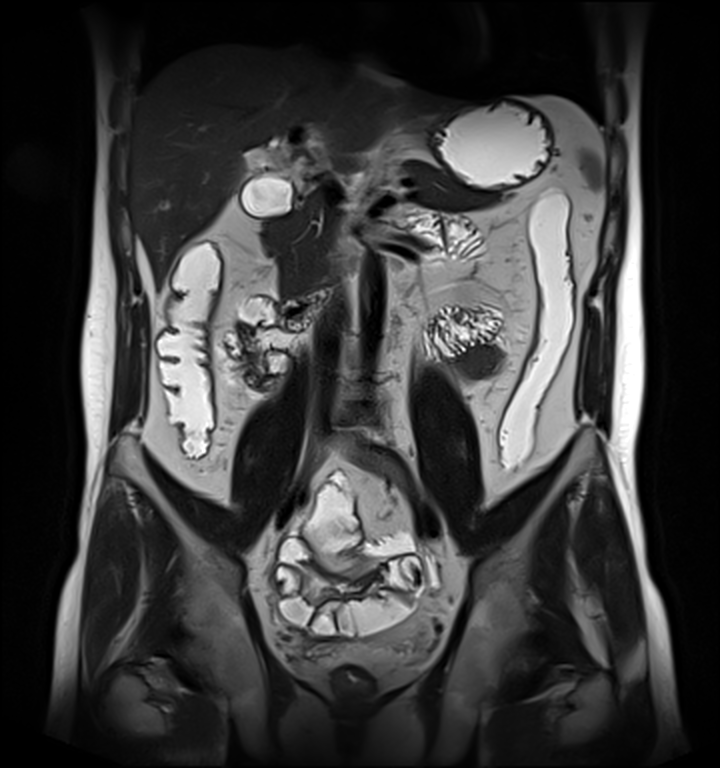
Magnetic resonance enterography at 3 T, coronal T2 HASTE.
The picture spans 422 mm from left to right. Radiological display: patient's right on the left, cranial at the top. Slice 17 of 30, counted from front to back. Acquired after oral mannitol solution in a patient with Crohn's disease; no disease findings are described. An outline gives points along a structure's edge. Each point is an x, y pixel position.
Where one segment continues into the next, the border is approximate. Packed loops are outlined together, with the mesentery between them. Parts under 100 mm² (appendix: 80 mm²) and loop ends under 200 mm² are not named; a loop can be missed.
Seen on this image: the stomach on the left side, the duodenum on both sides, the small intestine on both sides, the ascending colon on the right side, the transverse colon on the right side, the descending colon on the left side, the sigmoid colon and the rectum.
Stomach: outline (502, 98) (521, 100) (547, 116) (553, 128) (551, 159) (537, 177) (519, 187) (501, 191) (468, 187) (436, 159) (438, 128) (460, 110).
Duodenum, 3 separate parts: outline (264, 170) (275, 170) (295, 184) (295, 205) (283, 217) (254, 219) (238, 205) (240, 186) (250, 176); outline (324, 284) (333, 284) (337, 289) (313, 327) (301, 333) (286, 331) (280, 325) (278, 304); outline (412, 206) (427, 206) (441, 214) (443, 249) (406, 227) (406, 216).
Small intestine, 4 separate parts: outline (252, 294) (273, 296) (279, 325) (286, 332) (305, 334) (287, 373) (265, 393) (252, 391) (239, 377) (230, 379) (218, 349) (224, 332) (236, 319) (238, 306); outline (288, 532) (297, 532) (311, 552) (311, 567) (305, 570) (307, 585) (303, 590) (310, 600) (320, 597) (328, 580) (363, 584) (376, 567) (376, 560) (362, 551) (364, 542) (394, 532) (411, 534) (431, 587) (417, 600) (413, 613) (387, 631) (361, 639) (314, 637) (284, 623) (276, 611) (278, 594) (270, 583) (270, 572) (278, 542); outline (480, 302) (497, 306) (505, 316) (505, 363) (497, 375) (474, 381) (464, 377) (453, 363) (428, 357) (422, 332) (442, 306) (473, 306); outline (442, 214) (467, 216) (481, 230) (485, 253) (479, 259) (452, 261) (444, 257) (446, 242).
The ascending colon lies at outline (184, 250) (196, 258) (223, 260) (223, 287) (211, 324) (217, 425) (211, 434) (209, 453) (197, 461) (180, 451) (178, 434) (168, 423) (154, 351) (154, 338) (164, 327) (164, 302) (170, 293) (168, 278).
The transverse colon is seen at outline (204, 238) (217, 242) (223, 259) (212, 261) (190, 255) (186, 251) (190, 244).
The descending colon is seen at outline (550, 186) (565, 190) (573, 204) (569, 241) (577, 286) (575, 325) (561, 367) (539, 410) (535, 449) (521, 467) (506, 471) (498, 463) (496, 428) (530, 347) (536, 317) (536, 284) (526, 239) (526, 212) (538, 194).
The sigmoid colon occupies outline (334, 470) (345, 474) (347, 491) (357, 502) (365, 532) (359, 553) (369, 560) (367, 569) (349, 579) (322, 573) (300, 537) (300, 526) (310, 515) (316, 490).
The rectum occupies outline (344, 662) (363, 666) (377, 680) (377, 691) (369, 699) (342, 703) (332, 693) (330, 672).